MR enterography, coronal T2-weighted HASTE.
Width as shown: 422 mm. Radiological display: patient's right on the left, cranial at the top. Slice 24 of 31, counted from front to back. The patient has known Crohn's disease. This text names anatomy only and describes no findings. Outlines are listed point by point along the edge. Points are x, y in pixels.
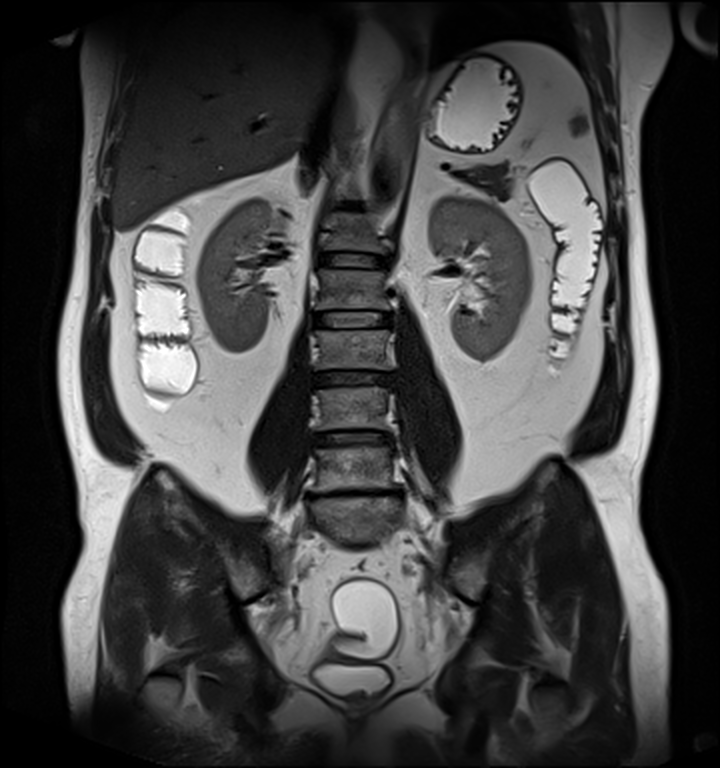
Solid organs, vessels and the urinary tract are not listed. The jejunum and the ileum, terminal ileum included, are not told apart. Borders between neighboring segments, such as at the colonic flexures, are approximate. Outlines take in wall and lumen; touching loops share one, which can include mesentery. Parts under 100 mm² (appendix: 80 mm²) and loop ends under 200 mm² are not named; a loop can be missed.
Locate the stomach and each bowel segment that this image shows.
Seen on this image: the stomach to the left of the midline, the ascending colon to the right of the midline, the descending colon to the left of the midline, the sigmoid colon and the rectum.
The stomach occupies outline (468, 56) (487, 56) (511, 64) (521, 82) (523, 109) (513, 131) (491, 153) (452, 153) (434, 145) (426, 135) (426, 118) (432, 104).
Ascending colon: outline (166, 208) (189, 214) (193, 222) (183, 252) (179, 285) (189, 294) (185, 309) (193, 326) (191, 345) (201, 361) (195, 387) (181, 397) (158, 395) (136, 379) (138, 336) (132, 321) (136, 281) (132, 246) (142, 226).
The descending colon is seen at outline (552, 154) (561, 154) (577, 166) (601, 206) (605, 224) (595, 289) (583, 314) (583, 327) (571, 344) (567, 371) (557, 381) (546, 375) (544, 365) (544, 346) (548, 341) (546, 298) (554, 242) (550, 228) (534, 209) (530, 192) (522, 187) (526, 172).
The sigmoid colon lies at outline (352, 576) (381, 580) (395, 594) (401, 616) (399, 635) (338, 631) (330, 613) (330, 594) (342, 580).
The rectum occupies outline (338, 632) (399, 636) (397, 647) (383, 660) (393, 672) (393, 687) (385, 695) (365, 701) (342, 701) (308, 681) (306, 670) (316, 663).